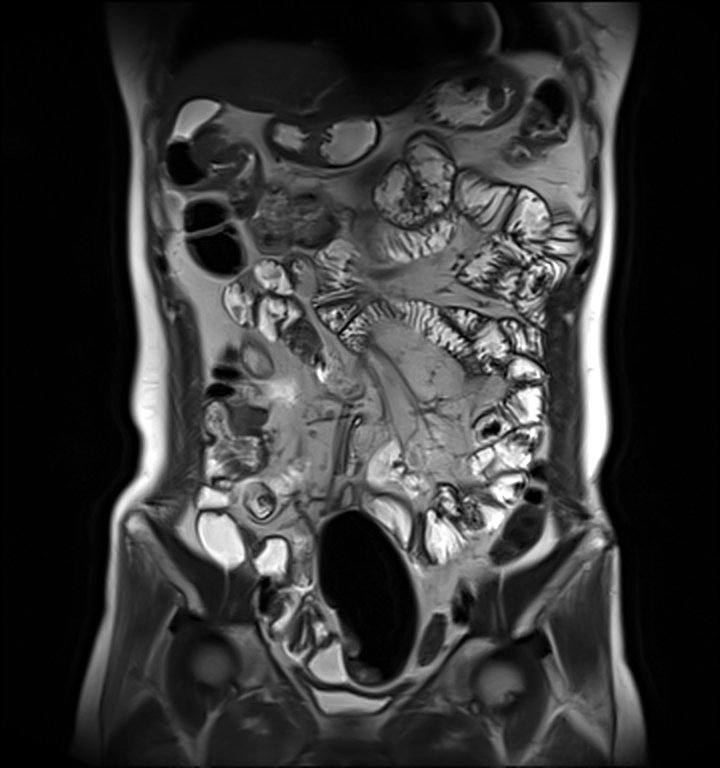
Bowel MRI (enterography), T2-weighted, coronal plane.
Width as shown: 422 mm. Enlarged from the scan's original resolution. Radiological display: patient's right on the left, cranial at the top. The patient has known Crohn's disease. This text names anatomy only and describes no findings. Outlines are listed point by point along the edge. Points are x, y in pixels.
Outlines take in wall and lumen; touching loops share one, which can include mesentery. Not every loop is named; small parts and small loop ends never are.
The slice passes through the stomach on both sides of the midline, the small bowel on both sides of the midline, the cecum on the patient's right, the ascending colon on the patient's right, the transverse colon on both sides of the midline and the sigmoid colon.
The stomach lies in 2 separate regions: outline 350,112 369,112 381,124 379,145 355,165 324,169 294,163 276,157 264,141 266,122 278,114 325,124; outline 482,58 495,58 523,76 525,97 517,113 485,131 454,131 422,119 430,86 456,68.
The small bowel lies in 2 separate regions: outline 264,466 259,472 259,479 264,482 277,478 288,466 299,468 301,481 297,491 267,521 248,519 241,507 234,507 233,513 256,540 274,534 287,538 294,570 304,560 311,564 311,597 323,612 329,629 343,644 345,675 341,679 318,679 303,663 292,659 282,647 282,636 270,633 268,580 260,577 249,561 224,569 204,551 196,537 194,498 200,484 213,488 220,480 239,480; outline 422,130 437,134 458,166 475,168 492,180 529,186 545,198 554,214 569,214 575,220 577,245 569,258 567,273 545,298 543,365 547,370 547,403 541,443 527,470 523,497 499,529 478,531 443,565 416,569 374,513 372,498 364,489 364,464 390,436 397,436 423,450 423,471 432,482 467,484 470,476 462,460 478,447 472,422 504,397 508,382 503,377 468,373 445,349 395,317 376,321 365,345 352,351 318,321 304,297 307,319 321,340 327,377 320,381 312,368 280,339 265,344 271,364 269,373 253,379 281,382 293,390 293,397 269,410 265,429 238,427 232,410 218,400 227,400 232,386 242,378 254,377 242,363 244,330 222,307 222,290 262,258 307,252 304,248 319,248 336,234 353,250 351,271 361,284 364,302 425,300 436,306 471,308 496,318 518,315 507,301 458,281 458,270 488,237 485,229 463,217 455,220 453,237 441,251 405,263 390,259 388,248 396,239 396,228 372,201 374,170 399,160 406,140, not counting the area inside outline 422,496 427,498 427,505 423,509 414,509 412,502.
The cecum occupies outline 210,400 227,406 238,428 265,430 269,436 267,465 239,479 220,479 213,487 202,483 204,408.
Ascending colon: outline 198,198 221,202 229,212 227,221 239,230 247,259 235,275 212,277 188,255 182,214 186,204.
Transverse colon, 2 separate parts: outline 206,132 219,134 228,146 238,142 253,144 263,160 259,185 279,188 290,198 313,196 333,220 337,233 319,247 300,247 290,241 279,253 258,251 254,228 244,221 241,211 234,209 227,189 190,189 174,183 168,175 166,156 170,148 180,144 193,148; outline 548,76 561,80 571,96 571,125 533,163 510,165 502,157 502,148 518,133 536,86.
The sigmoid colon appears in 3 parts: outline 346,510 363,510 389,536 411,570 419,602 419,629 403,673 389,683 373,687 360,685 348,675 344,661 348,640 318,585 316,536 326,520; outline 434,612 445,614 447,631 437,655 429,663 422,663 422,638; outline 516,510 521,510 528,518 537,516 543,522 541,537 519,559 496,565 490,559 490,550 502,537.